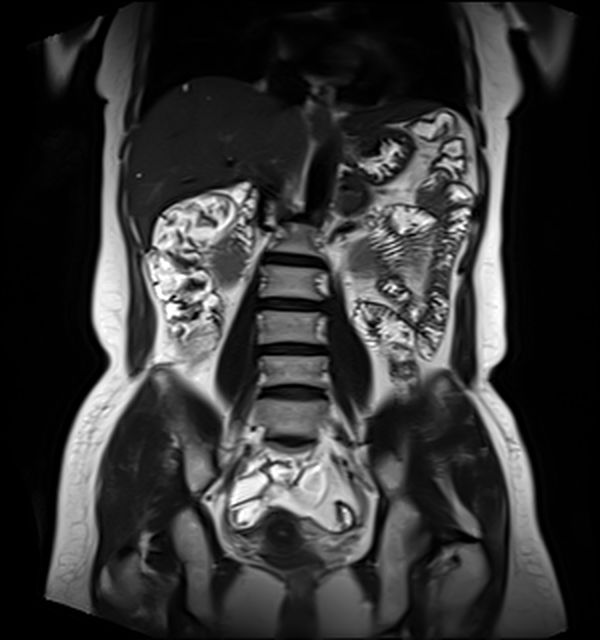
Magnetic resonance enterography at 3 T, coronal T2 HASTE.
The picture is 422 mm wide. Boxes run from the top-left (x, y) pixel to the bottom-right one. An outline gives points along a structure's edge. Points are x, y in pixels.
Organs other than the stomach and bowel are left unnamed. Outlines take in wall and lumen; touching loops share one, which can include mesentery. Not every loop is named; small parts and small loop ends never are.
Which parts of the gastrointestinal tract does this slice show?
Seen on this image: the stomach on the patient's left, the duodenum on the patient's right, the small intestine (jejunum and ileum) on both sides of the midline, the cecum on the patient's right, the ascending colon on the patient's right, the transverse colon on the patient's left, the descending colon on the patient's left and the sigmoid colon on the patient's left.
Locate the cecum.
Outline 208,308 215,308 218,314 223,314 223,325 211,355 198,355 182,347 168,326 176,320 193,318.
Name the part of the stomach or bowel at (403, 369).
Descending colon.
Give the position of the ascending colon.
Box (146, 192) to (237, 325).
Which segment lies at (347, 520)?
Sigmoid colon.